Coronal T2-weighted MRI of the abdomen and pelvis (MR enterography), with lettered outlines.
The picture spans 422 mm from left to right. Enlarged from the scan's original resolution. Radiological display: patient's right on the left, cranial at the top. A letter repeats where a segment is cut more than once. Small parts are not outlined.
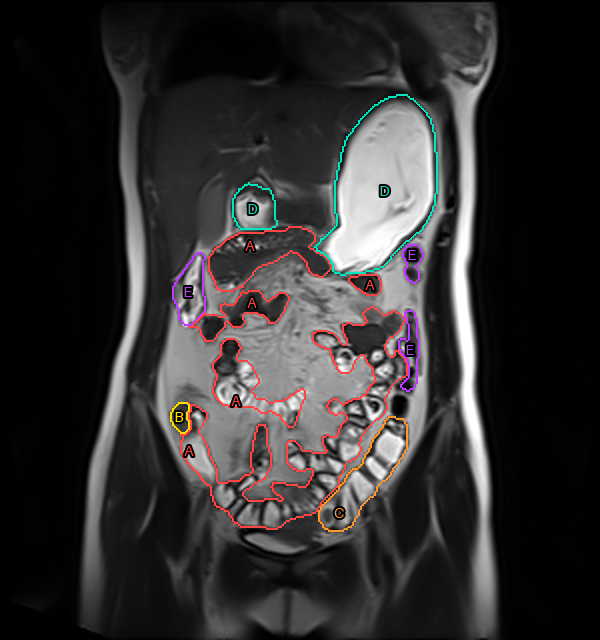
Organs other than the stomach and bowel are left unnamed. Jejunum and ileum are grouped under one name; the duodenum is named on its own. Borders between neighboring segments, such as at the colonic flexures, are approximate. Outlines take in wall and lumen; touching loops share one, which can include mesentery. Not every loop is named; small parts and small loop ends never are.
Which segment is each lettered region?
A: jejunum/ileum
B: cecum
C: sigmoid colon
D: stomach
E: transverse colon